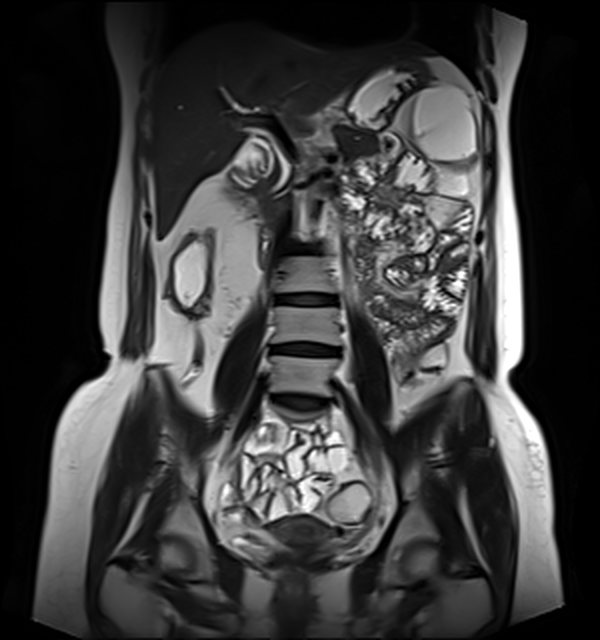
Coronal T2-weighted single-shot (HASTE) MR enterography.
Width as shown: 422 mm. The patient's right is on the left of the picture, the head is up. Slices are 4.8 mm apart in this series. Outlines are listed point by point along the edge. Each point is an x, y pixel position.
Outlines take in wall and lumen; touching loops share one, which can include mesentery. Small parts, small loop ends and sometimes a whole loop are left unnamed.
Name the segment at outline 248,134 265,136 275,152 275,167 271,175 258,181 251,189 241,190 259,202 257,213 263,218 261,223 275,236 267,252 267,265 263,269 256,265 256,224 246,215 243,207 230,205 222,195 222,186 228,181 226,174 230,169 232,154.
Duodenum.
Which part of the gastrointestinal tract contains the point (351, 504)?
Sigmoid colon.
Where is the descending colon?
Outline 462,112 473,114 477,124 475,155 455,161 430,161 420,151 422,140.
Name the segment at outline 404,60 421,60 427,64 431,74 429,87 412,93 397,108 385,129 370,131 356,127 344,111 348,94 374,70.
Stomach.
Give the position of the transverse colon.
Outline 430,86 455,86 463,90 471,113 462,111 428,133 418,149 410,141 410,108 414,98; outline 470,156 473,156 469,168 471,191 467,201 460,203 453,211 448,211 445,205 434,199 432,162 455,162.
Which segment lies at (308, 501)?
Small intestine (jejunum and ileum).
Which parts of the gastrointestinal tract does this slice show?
Seen on this image: the stomach on the left side, the duodenum on both sides, the small intestine (jejunum and ileum) on both sides, the appendix on the right side, the cecum on the right side, the ascending colon on the right side, the transverse colon on the left side, the descending colon on the left side and the sigmoid colon on the left side.